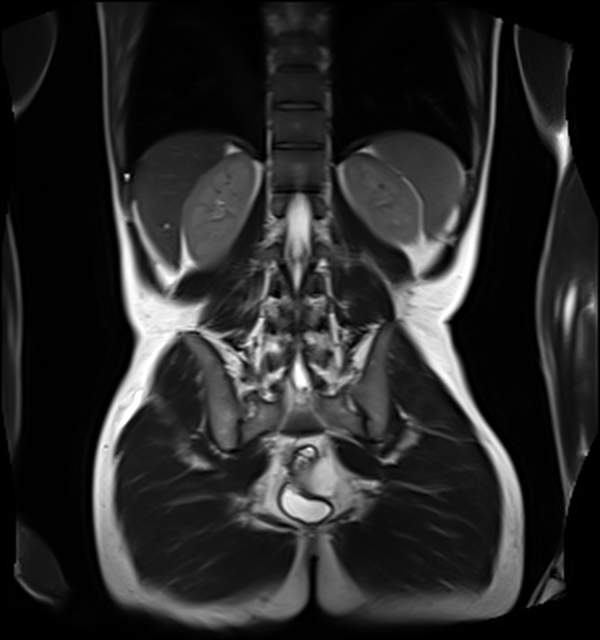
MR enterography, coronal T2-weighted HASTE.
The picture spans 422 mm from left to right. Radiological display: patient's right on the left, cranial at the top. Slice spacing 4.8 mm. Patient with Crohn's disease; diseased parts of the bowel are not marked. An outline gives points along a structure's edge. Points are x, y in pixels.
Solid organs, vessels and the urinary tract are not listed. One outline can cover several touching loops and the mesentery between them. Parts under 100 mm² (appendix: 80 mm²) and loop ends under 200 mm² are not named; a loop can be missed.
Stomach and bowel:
- Sigmoid colon: outline 290,442 296,446 315,444 317,451 333,462 339,472 339,489 331,501 314,497 316,486 307,475 288,471 284,467 284,454
- Rectum: outline 288,472 307,476 315,486 313,497 333,504 335,511 323,523 302,525 286,517 278,509 276,494 278,488 288,479